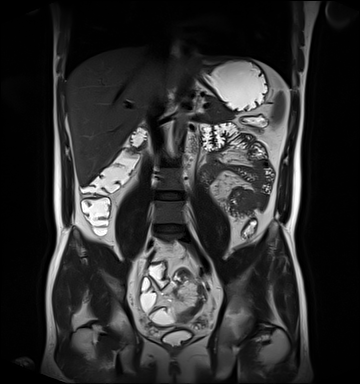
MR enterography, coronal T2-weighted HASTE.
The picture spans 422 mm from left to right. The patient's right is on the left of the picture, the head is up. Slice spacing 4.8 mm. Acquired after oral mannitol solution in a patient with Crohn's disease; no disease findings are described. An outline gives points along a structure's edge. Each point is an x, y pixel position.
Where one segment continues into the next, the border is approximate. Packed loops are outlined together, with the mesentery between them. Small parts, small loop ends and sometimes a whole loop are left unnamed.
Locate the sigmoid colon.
Outline (160, 260) (167, 262) (166, 272) (169, 278) (169, 282) (162, 289) (159, 289) (156, 286) (147, 273) (149, 264).
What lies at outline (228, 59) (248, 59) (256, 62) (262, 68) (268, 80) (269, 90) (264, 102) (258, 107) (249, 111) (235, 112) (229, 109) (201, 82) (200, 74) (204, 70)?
Stomach.
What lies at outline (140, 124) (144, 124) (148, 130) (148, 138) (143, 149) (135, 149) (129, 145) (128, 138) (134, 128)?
Duodenum.
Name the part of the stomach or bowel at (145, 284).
Small bowel.
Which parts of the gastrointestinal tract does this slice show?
Seen on this image: the stomach to the left of the midline, the duodenum to the right of the midline, the small bowel on both sides of the midline, the ascending colon to the right of the midline, the transverse colon to the right of the midline, the descending colon to the left of the midline, the sigmoid colon and the rectum.